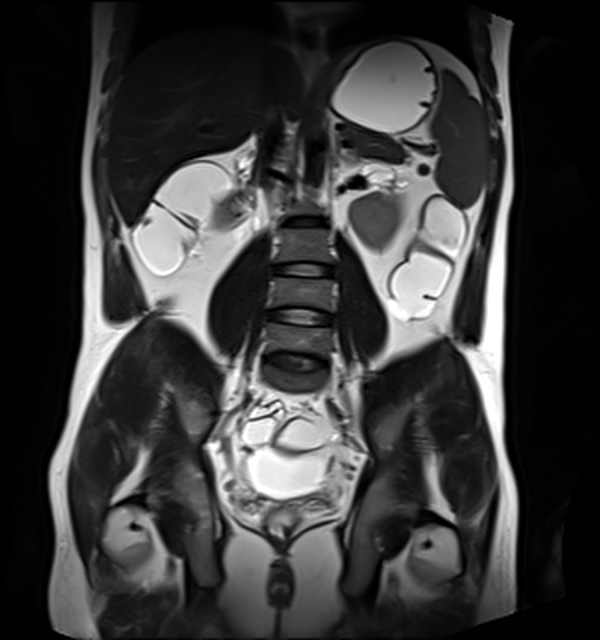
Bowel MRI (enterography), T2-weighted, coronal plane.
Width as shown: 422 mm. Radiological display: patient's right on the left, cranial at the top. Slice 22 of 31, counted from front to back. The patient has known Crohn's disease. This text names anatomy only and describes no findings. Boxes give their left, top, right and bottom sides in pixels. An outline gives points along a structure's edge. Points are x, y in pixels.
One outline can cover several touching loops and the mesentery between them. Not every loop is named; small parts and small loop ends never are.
The slice passes through the stomach on the patient's left, the duodenum on the patient's right, the small bowel on both sides of the midline, the ascending colon on the patient's right, the descending colon on the patient's left, the sigmoid colon and the rectum.
The stomach occupies box left=324, top=36, right=439, bottom=135.
The duodenum is seen at box left=230, top=146, right=257, bottom=215.
The small bowel lies in 2 separate regions: box left=238, top=386, right=285, bottom=449; box left=360, top=158, right=407, bottom=193.
The ascending colon is seen at outline (184, 160) (209, 160) (225, 166) (241, 183) (239, 191) (217, 202) (213, 219) (195, 234) (189, 253) (177, 271) (158, 277) (142, 265) (132, 241) (132, 230) (148, 209) (152, 192) (164, 176).
The descending colon is seen at box left=384, top=192, right=469, bottom=325.
The sigmoid colon lies at box left=270, top=416, right=325, bottom=455.
The rectum is seen at box left=260, top=504, right=301, bottom=543.